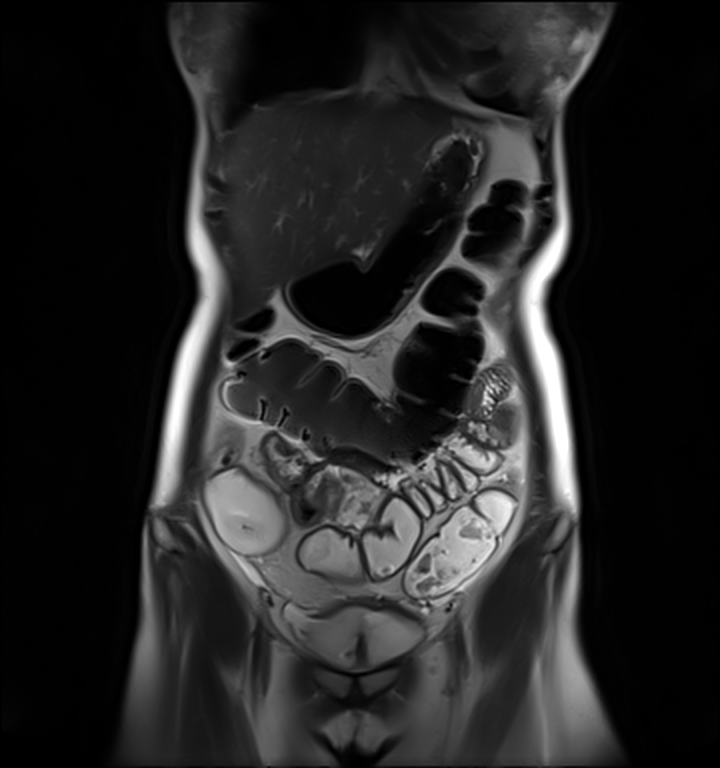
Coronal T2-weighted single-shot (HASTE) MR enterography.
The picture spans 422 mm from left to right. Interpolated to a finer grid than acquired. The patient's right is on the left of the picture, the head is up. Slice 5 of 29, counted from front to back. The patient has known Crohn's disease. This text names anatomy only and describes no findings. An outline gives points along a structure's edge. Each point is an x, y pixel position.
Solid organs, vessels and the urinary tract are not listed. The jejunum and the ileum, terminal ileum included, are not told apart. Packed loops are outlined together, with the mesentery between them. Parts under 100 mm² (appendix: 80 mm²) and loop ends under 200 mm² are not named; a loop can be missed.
{"stomach": "outline 454,128 479,132 489,144 489,157 447,255 421,282 399,315 365,339 338,341 300,323 284,303 284,282 294,272 336,254 367,260 384,236 402,221 420,179 426,148 436,136", "small intestine (jejunum and ileum)": "outline 502,360 511,362 517,375 501,405 513,406 519,416 517,435 503,452 503,465 486,475 475,491 430,517 423,524 415,549 389,579 332,583 327,577 304,571 296,563 294,550 312,526 292,519 288,490 264,473 262,436 279,432 298,448 319,452 326,460 349,456 389,468 408,456 427,452 476,399 474,380 478,374", "cecum": "outline 234,462 269,482 285,504 289,518 287,535 279,549 267,557 238,557 230,553 206,519 202,507 204,482 214,470", "ascending colon": "outline 230,422 241,430 239,457 212,471 218,434 222,426", "transverse colon": "outline 450,266 473,272 485,284 485,297 477,312 485,347 471,376 475,391 469,403 427,451 408,455 389,467 349,455 326,459 277,427 246,419 224,407 220,384 228,375 224,365 226,338 232,326 262,302 275,310 275,323 263,338 264,344 299,338 326,360 339,364 348,378 361,380 380,400 389,402 396,393 392,368 398,348 416,324 444,323 422,309 420,296 426,284; outline 504,178 519,180 527,188 521,208 523,227 517,241 501,254 499,263 484,267 464,259 460,246 468,233 468,216 486,201 490,186", "sigmoid colon": "outline 498,472 507,472 515,480 517,509 495,553 459,589 429,605 410,599 400,585 402,566 410,554 454,508 489,486"}